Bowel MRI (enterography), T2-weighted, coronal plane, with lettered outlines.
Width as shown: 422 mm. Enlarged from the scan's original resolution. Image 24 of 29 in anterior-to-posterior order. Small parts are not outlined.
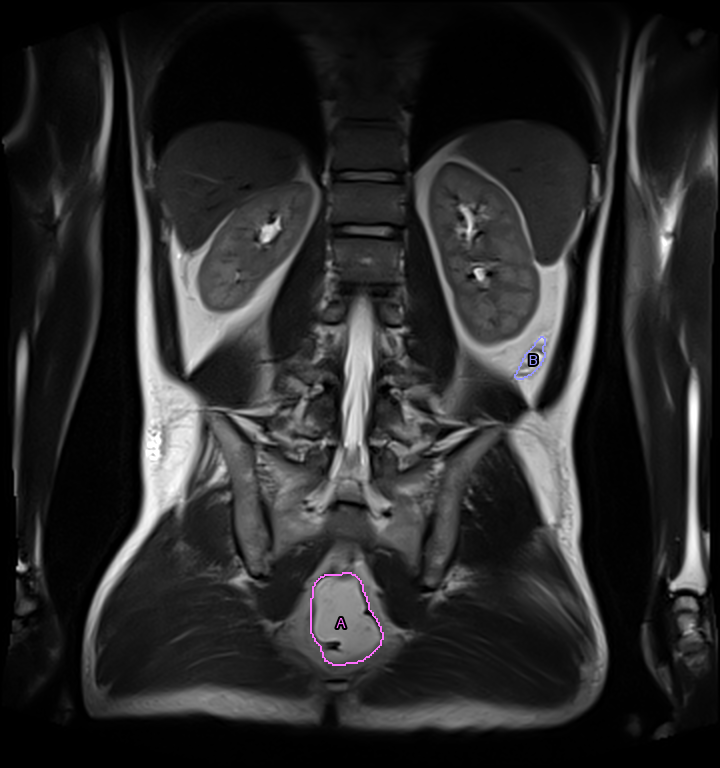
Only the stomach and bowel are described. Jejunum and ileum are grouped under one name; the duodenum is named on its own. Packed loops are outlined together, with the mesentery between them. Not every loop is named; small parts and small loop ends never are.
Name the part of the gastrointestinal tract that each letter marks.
A: rectum
B: descending colon